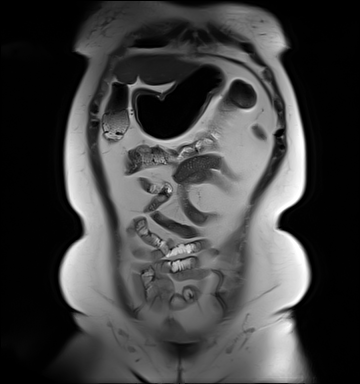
MR enterography, coronal T2-weighted HASTE.
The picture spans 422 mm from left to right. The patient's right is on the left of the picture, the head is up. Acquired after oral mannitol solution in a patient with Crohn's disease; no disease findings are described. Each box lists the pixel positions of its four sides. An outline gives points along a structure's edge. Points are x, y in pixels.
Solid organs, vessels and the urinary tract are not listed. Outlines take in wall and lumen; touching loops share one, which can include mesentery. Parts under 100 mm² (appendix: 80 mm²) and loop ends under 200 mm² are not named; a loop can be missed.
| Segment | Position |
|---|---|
| stomach | box left=130, top=63, right=224, bottom=141 |
| small bowel | outline (140, 215) (146, 217) (148, 228) (164, 241) (171, 239) (175, 245) (178, 245) (205, 239) (209, 240) (211, 248) (219, 251) (216, 258) (200, 266) (210, 270) (210, 273) (204, 277) (206, 279) (204, 292) (192, 303) (181, 309) (166, 309) (159, 312) (142, 304) (138, 292) (138, 284) (134, 276) (134, 273) (140, 273) (132, 267) (131, 264) (134, 262) (151, 263) (153, 261) (135, 256) (127, 242) (127, 227) (134, 218), excluding the area inside outline (136, 234) (137, 234) (138, 236) (145, 243) (155, 247) (153, 249) (151, 249) (150, 248) (148, 248) (143, 244) (140, 244) (140, 242) (137, 240) (135, 236) and outline (157, 271) (167, 273) (179, 282) (187, 280) (198, 280) (198, 281) (195, 284) (186, 284) (181, 289) (180, 293) (178, 291) (173, 292) (169, 299) (164, 300) (158, 294) (158, 288) (151, 283) (156, 278); outline (137, 177) (147, 177) (160, 187) (163, 180) (169, 181) (173, 185) (171, 196) (167, 201) (160, 204) (156, 209) (180, 223) (197, 227) (201, 231) (201, 234) (188, 239) (176, 236) (169, 230) (157, 224) (147, 213) (144, 213) (143, 209) (154, 196) (141, 187); outline (209, 153) (218, 153) (223, 156) (227, 166) (237, 174) (240, 174) (242, 179) (232, 182) (235, 187) (233, 194) (225, 193) (209, 183) (195, 183) (188, 189) (189, 201) (195, 208) (205, 213) (219, 215) (209, 224) (198, 225) (190, 222) (178, 206) (176, 200) (178, 184) (172, 179) (171, 174) (176, 167) (183, 163) (185, 159) (194, 155) |
| transverse colon | box left=101, top=82, right=128, bottom=142; outline (213, 130) (216, 130) (219, 134) (216, 150) (202, 150) (200, 153) (185, 158) (178, 166) (172, 164) (147, 166) (131, 174) (126, 174) (124, 171) (127, 167) (125, 163) (126, 151) (133, 147) (146, 143) (147, 146) (151, 148) (155, 145) (164, 151) (172, 150) (187, 142) (191, 143) (204, 133) (210, 133); box left=218, top=78, right=256, bottom=111 |
| descending colon | outline (254, 124) (258, 124) (262, 128) (266, 136) (264, 140) (262, 140) (255, 134) (252, 128) |